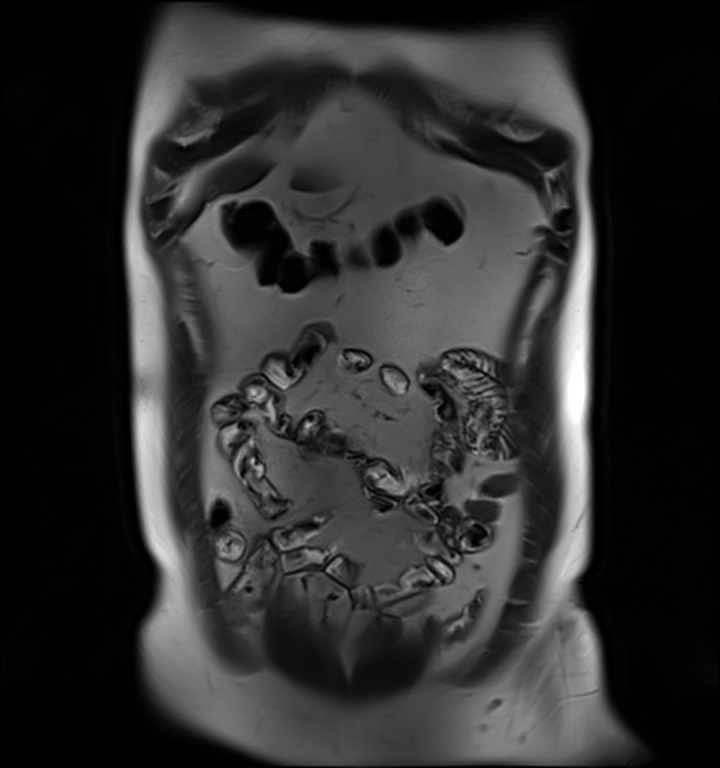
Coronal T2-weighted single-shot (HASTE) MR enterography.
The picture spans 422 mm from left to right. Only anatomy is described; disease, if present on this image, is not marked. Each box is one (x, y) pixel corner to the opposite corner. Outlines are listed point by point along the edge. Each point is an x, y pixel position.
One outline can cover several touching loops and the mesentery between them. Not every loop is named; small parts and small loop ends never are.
Small intestine, 3 separate parts: outline 314,322 331,324 335,341 313,362 305,377 285,392 285,411 299,418 308,410 323,410 329,425 345,434 356,448 414,472 428,467 436,429 434,406 416,383 416,368 433,362 448,348 483,350 507,368 505,393 515,455 505,461 472,455 463,471 447,480 445,493 447,501 459,508 468,498 480,497 478,488 486,478 504,472 515,474 517,489 497,500 501,515 495,524 493,545 466,555 455,570 455,579 449,585 436,587 425,607 403,618 399,631 378,627 369,611 356,611 345,625 330,627 322,621 322,606 315,601 301,611 286,611 270,603 254,613 238,605 228,591 240,564 250,553 252,538 265,534 276,524 266,521 254,509 228,462 218,453 218,430 210,417 210,406 218,398 233,394 240,382 258,369 268,352 289,350 302,328, excluding the area inside outline 260,426 276,438 295,444 304,454 347,460 357,474 363,497 378,514 401,510 421,522 423,529 415,540 421,561 408,565 391,581 366,583 357,561 333,545 316,543 330,519 329,513 316,511 286,523 294,502 278,491 266,473 258,445; box (336, 348) to (373, 373); box (378, 362) to (409, 395).
The cecum lies at box (216, 530) to (245, 561).
The transverse colon lies in 2 separate regions: outline 254,198 267,200 273,206 302,254 308,253 308,244 314,238 335,242 341,273 335,279 316,281 293,295 260,287 252,260 228,245 218,225 218,208 224,202; outline 430,196 457,198 463,204 465,233 459,241 446,247 424,229 415,243 403,244 401,259 393,267 382,269 372,263 367,269 352,269 346,265 344,256 352,246 359,246 370,255 370,234 376,226 391,222 400,210.
The sigmoid colon is seen at box (424, 606) to (471, 643).